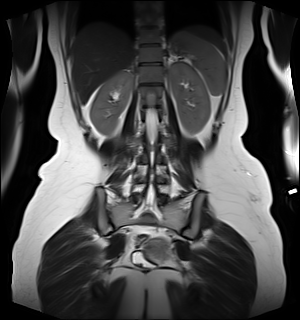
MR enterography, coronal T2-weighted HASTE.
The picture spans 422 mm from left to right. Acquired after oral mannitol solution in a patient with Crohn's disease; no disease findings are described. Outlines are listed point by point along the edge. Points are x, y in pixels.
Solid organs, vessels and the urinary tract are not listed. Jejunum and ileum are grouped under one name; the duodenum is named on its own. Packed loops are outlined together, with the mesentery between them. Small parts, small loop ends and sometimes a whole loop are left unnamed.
Seen on this image: the sigmoid colon and the rectum.
The sigmoid colon is seen at outline 138,234 147,234 148,237 141,243 139,247 136,248 135,237.
The rectum is seen at outline 134,250 143,251 147,259 157,264 156,267 143,268 133,265 130,262 130,254.